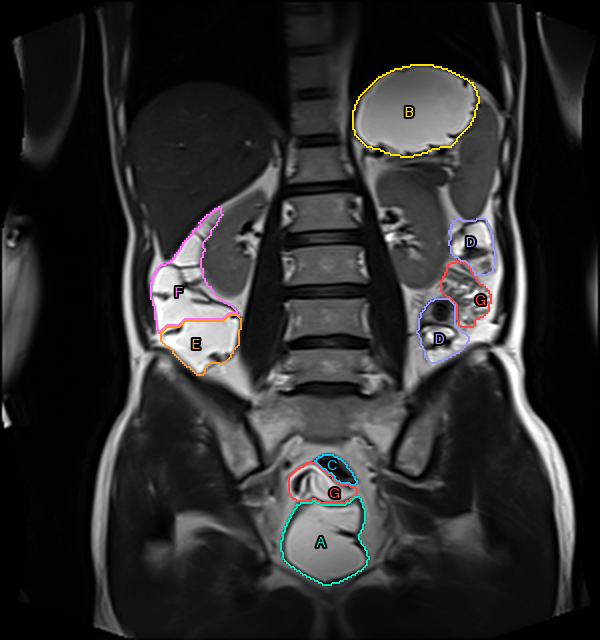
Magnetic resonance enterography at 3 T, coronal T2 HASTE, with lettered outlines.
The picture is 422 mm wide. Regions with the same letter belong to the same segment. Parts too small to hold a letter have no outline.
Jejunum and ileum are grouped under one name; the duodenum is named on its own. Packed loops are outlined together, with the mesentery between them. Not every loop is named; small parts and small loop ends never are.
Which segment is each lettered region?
A: rectum
B: stomach
C: sigmoid colon
D: descending colon
E: cecum
F: ascending colon
G: small bowel